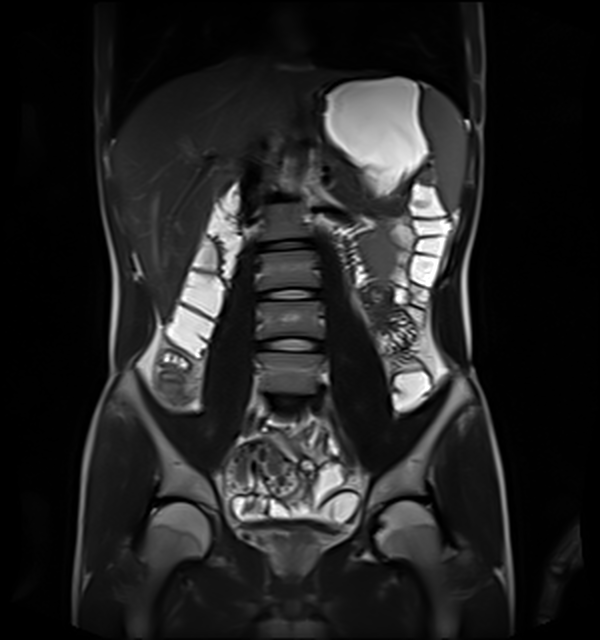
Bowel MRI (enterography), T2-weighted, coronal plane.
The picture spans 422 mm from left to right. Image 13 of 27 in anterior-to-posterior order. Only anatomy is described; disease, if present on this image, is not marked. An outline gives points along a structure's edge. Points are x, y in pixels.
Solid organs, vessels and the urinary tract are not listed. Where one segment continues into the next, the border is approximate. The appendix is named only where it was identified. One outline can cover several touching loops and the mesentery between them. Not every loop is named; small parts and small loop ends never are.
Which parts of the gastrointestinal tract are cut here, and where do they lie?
This slice shows the stomach to the left of the midline, the duodenum to the right of the midline, the small intestine on both sides of the midline, the cecum to the right of the midline, the ascending colon to the right of the midline, the transverse colon to the left of the midline, the descending colon to the left of the midline and the sigmoid colon on both sides of the midline.
The stomach occupies outline 388,74 405,74 421,84 421,119 431,155 421,171 399,193 387,199 374,199 364,189 358,172 324,141 320,133 320,110 322,94 332,84 346,78.
The duodenum occupies outline 234,180 239,182 241,188 243,201 239,212 239,225 243,230 245,243 237,260 235,277 231,285 228,285 218,273 218,252 214,242 204,235 204,226 212,202.
The small intestine appears in 3 parts: outline 310,422 323,426 339,442 341,461 347,470 343,485 312,505 303,517 264,517 255,521 240,521 234,517 230,509 232,494 249,494 254,490 263,490 262,482 267,491 282,502 293,502 308,489 296,456 305,454 316,464 321,464 326,459 321,445 308,447 304,443 302,430; outline 266,418 295,426 295,435 286,435 283,431 260,433 260,424; outline 358,224 367,228 363,235 356,235 355,239 359,244 357,251 369,273 376,280 385,282 396,268 403,270 407,280 405,309 415,325 419,326 417,357 404,355 395,371 376,347 368,316 352,285 350,272 342,267 336,251 336,236 342,230.
Cecum: outline 162,348 171,348 193,362 193,371 187,376 191,399 185,405 168,403 156,385 156,354.
The ascending colon occupies outline 204,238 215,246 217,273 227,284 227,291 209,345 199,361 192,361 187,355 164,347 162,324 170,315 184,274.
Transverse colon: outline 410,220 413,231 417,234 413,249 402,247 392,237 392,228 396,224 409,224.
The descending colon appears in 2 parts: outline 404,356 421,360 429,370 433,387 425,397 408,397 390,387 390,378; outline 414,182 433,184 437,188 453,222 441,269 425,310 425,323 421,327 408,313 412,298 406,268 418,241 408,213 408,192.
The sigmoid colon appears in 3 parts: outline 254,438 271,440 293,462 301,482 297,495 278,499 261,479 247,493 232,493 226,489 222,472 228,460 240,444; outline 344,488 351,488 361,496 361,503 353,521 345,525 324,521 316,511 318,506 328,496; outline 390,390 395,390 408,398 423,398 423,401 409,411 398,413 392,407.